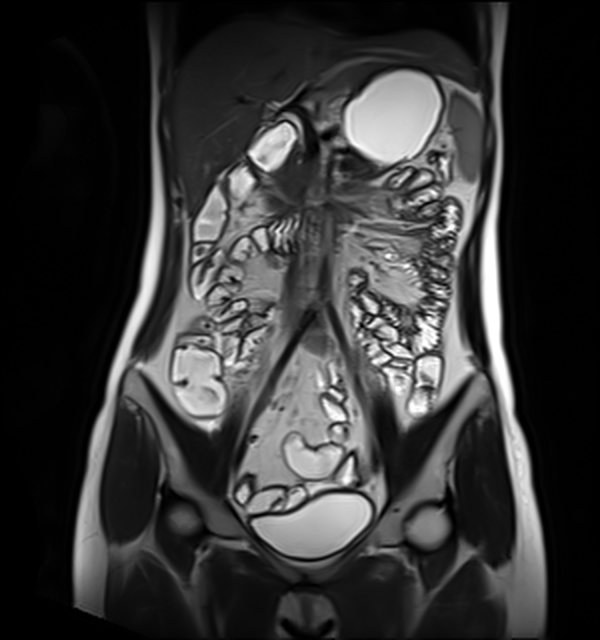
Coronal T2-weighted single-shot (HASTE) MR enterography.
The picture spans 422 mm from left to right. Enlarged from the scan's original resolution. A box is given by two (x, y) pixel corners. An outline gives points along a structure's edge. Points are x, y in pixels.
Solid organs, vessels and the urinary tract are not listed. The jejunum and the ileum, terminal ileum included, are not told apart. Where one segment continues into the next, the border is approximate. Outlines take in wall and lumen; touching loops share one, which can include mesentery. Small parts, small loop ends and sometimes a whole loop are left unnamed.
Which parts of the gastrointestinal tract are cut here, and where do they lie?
This slice shows the stomach on both sides of the midline, the duodenum, the small bowel on both sides of the midline, the ascending colon on the patient's right, the transverse colon on the patient's right, the descending colon on the patient's left and the sigmoid colon.
The stomach appears in 2 parts: box (224, 160)-(265, 207); box (340, 66)-(445, 169).
The duodenum lies in 2 separate regions: box (244, 118)-(299, 173); box (268, 210)-(349, 251).
The small bowel appears in 3 parts: outline (260, 224) (267, 224) (273, 247) (285, 256) (285, 265) (272, 267) (265, 255) (250, 257) (243, 264) (245, 275) (235, 297) (247, 298) (252, 310) (271, 306) (273, 329) (257, 348) (257, 365) (249, 371) (234, 371) (231, 367) (224, 367) (222, 356) (214, 349) (214, 322) (208, 317) (206, 306) (196, 300) (210, 291) (222, 256) (234, 240); outline (328, 362) (337, 364) (337, 371) (347, 392) (347, 409) (351, 422) (349, 437) (345, 442) (347, 455) (341, 465) (333, 470) (333, 483) (328, 483) (295, 509) (250, 513) (238, 505) (232, 495) (236, 482) (244, 474) (249, 472) (255, 476) (256, 490) (270, 484) (293, 486) (302, 483) (288, 469) (282, 457) (282, 440) (288, 432) (299, 432) (310, 446) (326, 441) (330, 420) (320, 407) (318, 398) (324, 388) (318, 385) (318, 378) (326, 377); outline (404, 166) (435, 172) (435, 179) (443, 186) (441, 195) (459, 200) (463, 219) (453, 248) (453, 269) (449, 278) (451, 297) (441, 328) (441, 345) (420, 353) (413, 360) (411, 387) (396, 395) (380, 385) (364, 350) (356, 343) (348, 309) (350, 288) (346, 276) (352, 268) (363, 268) (369, 280) (367, 287) (372, 292) (408, 308) (413, 308) (422, 297) (422, 292) (412, 285) (410, 276) (382, 257) (386, 246) (395, 246) (402, 254) (415, 254) (420, 249) (420, 240) (402, 233) (402, 224) (390, 215) (388, 198) (392, 192) (382, 185) (388, 174).
Ascending colon: box (168, 316)-(227, 429).
Transverse colon: outline (216, 182) (223, 182) (231, 204) (229, 223) (219, 242) (225, 251) (209, 291) (194, 299) (188, 289) (188, 230) (210, 186).
The descending colon lies in 2 separate regions: outline (434, 350) (441, 352) (443, 367) (437, 381) (428, 381) (416, 375) (414, 366) (418, 356); outline (430, 150) (447, 150) (451, 154) (451, 181) (444, 183) (438, 177) (436, 168) (426, 161) (426, 154).
The sigmoid colon appears in 2 parts: outline (350, 450) (357, 450) (357, 457) (369, 472) (369, 483) (361, 491) (342, 489) (332, 481) (334, 470) (342, 465); outline (442, 368) (443, 381) (431, 407) (423, 415) (408, 415) (406, 398) (412, 387) (414, 372) (428, 382) (437, 382).